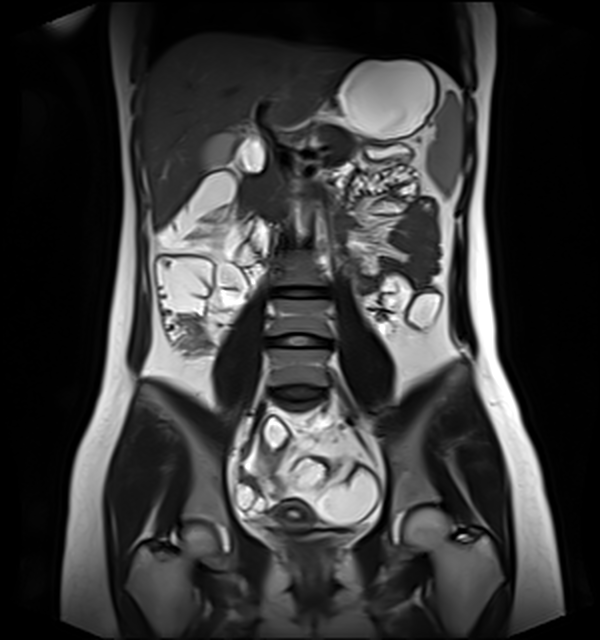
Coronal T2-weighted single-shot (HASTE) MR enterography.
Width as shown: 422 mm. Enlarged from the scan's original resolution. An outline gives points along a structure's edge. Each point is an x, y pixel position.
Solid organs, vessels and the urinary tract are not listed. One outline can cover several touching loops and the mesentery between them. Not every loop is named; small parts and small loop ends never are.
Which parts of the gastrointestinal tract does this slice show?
This slice shows the stomach on the patient's left, the duodenum, the small intestine (jejunum and ileum) on both sides of the midline, the cecum on the patient's right, the ascending colon on the patient's right, the descending colon on the patient's left and the sigmoid colon on both sides of the midline.
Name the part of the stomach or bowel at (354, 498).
Sigmoid colon.
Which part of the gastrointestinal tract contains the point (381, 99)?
Stomach.
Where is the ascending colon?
Outline 216,168 233,168 239,174 239,191 231,200 233,209 223,221 204,221 189,236 209,246 209,251 199,257 215,262 215,287 207,300 207,313 203,319 181,313 164,313 160,317 154,258 162,248 156,243 156,230 200,183 200,178.
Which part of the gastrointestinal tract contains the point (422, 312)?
Descending colon.
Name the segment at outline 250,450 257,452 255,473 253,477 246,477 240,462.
Small intestine (jejunum and ileum).